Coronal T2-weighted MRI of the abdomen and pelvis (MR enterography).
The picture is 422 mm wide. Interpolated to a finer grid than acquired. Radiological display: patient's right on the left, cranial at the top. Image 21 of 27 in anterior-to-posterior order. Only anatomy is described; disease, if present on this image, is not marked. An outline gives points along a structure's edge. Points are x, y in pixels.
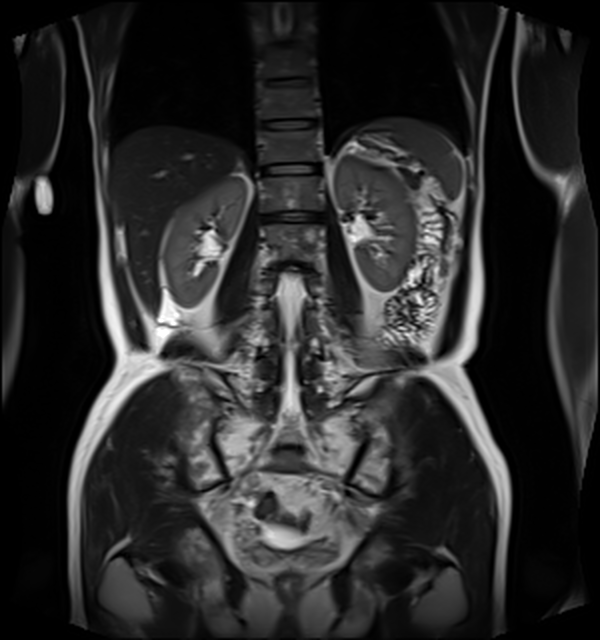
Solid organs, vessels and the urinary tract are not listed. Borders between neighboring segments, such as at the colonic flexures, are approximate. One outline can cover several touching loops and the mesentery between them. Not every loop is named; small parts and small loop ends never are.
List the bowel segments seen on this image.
This slice shows the stomach on the patient's left, the jejunum/ileum on the patient's left, the ascending colon on the patient's right, the descending colon on the patient's left, the sigmoid colon and the rectum.
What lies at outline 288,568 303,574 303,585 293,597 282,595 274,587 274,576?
Rectum.
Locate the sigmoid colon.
Outline 266,490 275,492 279,509 291,514 295,525 262,521 254,515 258,496.
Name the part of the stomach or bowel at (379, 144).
Stomach.
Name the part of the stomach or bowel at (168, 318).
Ascending colon.
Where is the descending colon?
Outline 432,198 436,202 443,204 448,210 451,210 455,214 455,219 451,226 449,249 445,256 445,259 447,260 447,273 443,277 440,275 440,262 442,261 442,230 444,229 444,220 438,213 436,206 432,203.
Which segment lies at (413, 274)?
Jejunum/ileum.